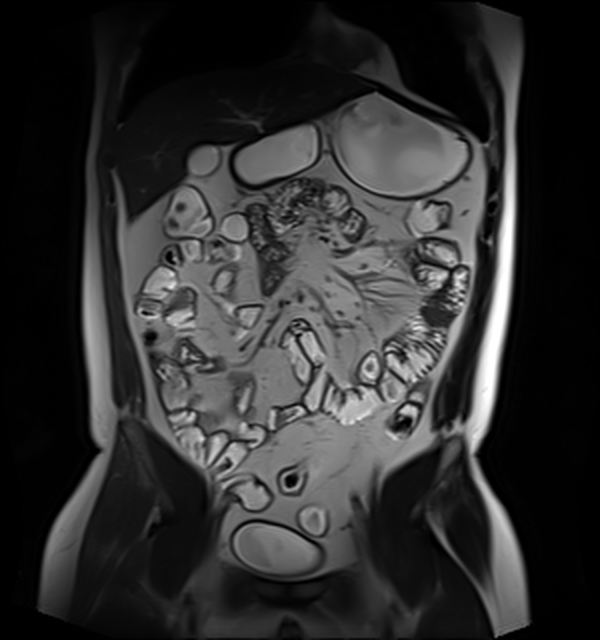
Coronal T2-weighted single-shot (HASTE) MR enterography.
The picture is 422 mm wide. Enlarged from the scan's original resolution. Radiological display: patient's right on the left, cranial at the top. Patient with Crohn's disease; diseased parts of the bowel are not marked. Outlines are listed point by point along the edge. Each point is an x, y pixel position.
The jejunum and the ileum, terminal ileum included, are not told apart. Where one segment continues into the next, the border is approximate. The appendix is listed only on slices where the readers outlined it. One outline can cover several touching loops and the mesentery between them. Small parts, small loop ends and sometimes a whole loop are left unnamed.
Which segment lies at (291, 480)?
Sigmoid colon.
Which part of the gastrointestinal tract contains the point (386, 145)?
Stomach.
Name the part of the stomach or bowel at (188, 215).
Transverse colon.
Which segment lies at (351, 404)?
Small intestine.
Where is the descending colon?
Outline 424,376 431,378 431,401 425,409 420,409 417,401 408,403 406,396 410,393 412,382.
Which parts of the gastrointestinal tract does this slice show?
This slice shows the stomach on both sides of the midline, the small intestine on both sides of the midline, the transverse colon on both sides of the midline, the descending colon to the left of the midline and the sigmoid colon on both sides of the midline.